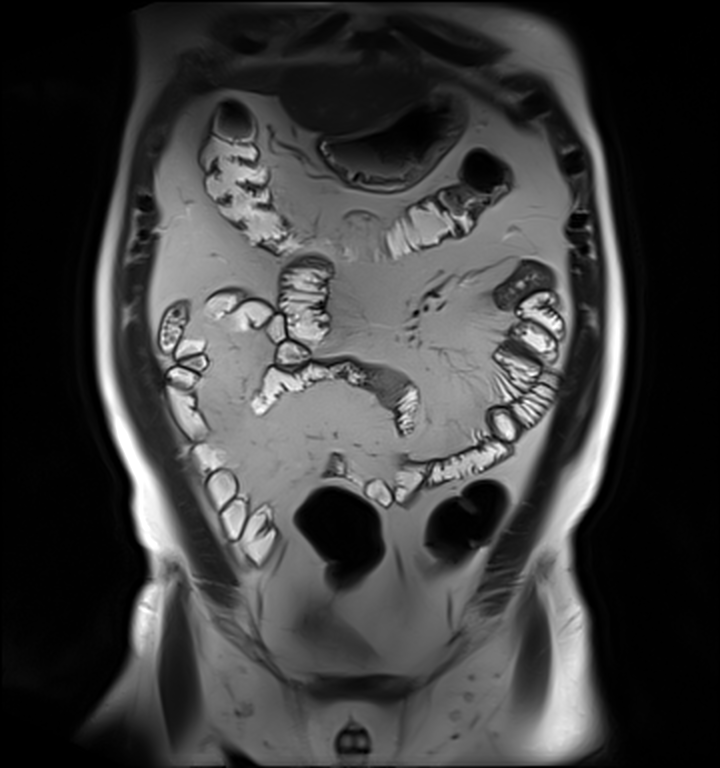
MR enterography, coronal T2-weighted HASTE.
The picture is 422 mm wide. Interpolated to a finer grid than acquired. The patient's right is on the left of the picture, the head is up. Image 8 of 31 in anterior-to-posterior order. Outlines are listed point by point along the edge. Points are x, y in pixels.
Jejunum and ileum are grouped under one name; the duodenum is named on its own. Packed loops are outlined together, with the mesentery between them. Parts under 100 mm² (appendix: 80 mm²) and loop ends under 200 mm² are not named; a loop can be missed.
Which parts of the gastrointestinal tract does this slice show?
Seen on this image: the stomach, the small intestine (jejunum and ileum) on both sides of the midline, the transverse colon on both sides of the midline and the sigmoid colon on both sides of the midline.
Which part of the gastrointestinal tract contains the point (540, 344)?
Small intestine (jejunum and ileum).
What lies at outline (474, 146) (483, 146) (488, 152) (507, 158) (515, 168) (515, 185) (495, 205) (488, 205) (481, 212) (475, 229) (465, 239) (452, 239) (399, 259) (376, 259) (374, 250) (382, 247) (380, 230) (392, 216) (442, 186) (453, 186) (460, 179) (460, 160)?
Transverse colon.
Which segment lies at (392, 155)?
Stomach.
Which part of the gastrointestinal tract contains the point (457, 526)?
Sigmoid colon.